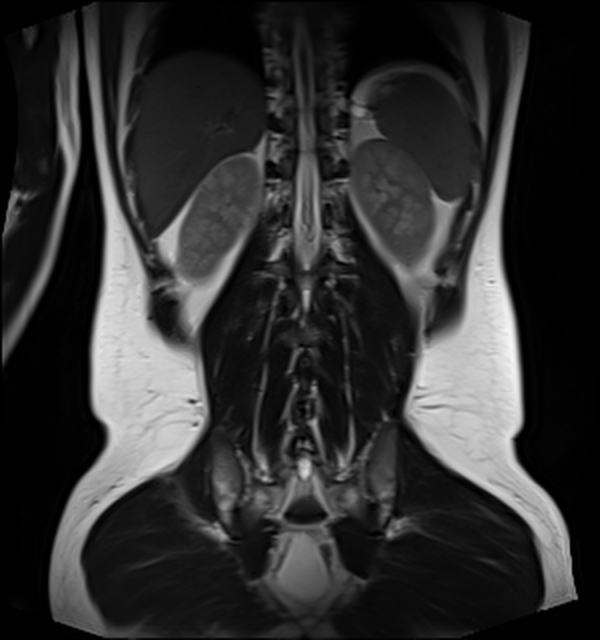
Magnetic resonance enterography at 3 T, coronal T2 HASTE.
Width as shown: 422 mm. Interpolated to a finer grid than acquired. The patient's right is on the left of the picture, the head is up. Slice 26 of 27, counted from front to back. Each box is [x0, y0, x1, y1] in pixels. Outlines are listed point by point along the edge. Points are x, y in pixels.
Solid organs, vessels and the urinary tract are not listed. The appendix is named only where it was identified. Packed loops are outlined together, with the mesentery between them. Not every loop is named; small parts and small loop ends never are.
Seen on this image: the stomach to the left of the midline and the rectum.
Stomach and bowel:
- Stomach: outline 380,72 383,77 369,88 365,96 365,115 356,117 348,107 350,94 360,82
- Rectum: box [272, 532, 333, 601]